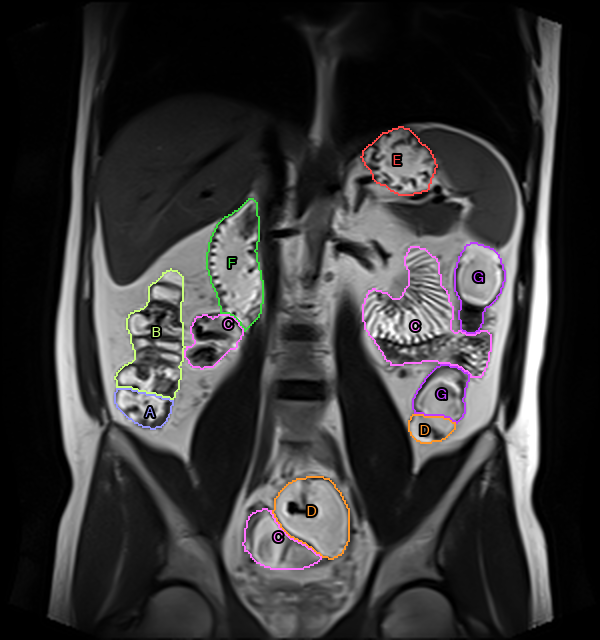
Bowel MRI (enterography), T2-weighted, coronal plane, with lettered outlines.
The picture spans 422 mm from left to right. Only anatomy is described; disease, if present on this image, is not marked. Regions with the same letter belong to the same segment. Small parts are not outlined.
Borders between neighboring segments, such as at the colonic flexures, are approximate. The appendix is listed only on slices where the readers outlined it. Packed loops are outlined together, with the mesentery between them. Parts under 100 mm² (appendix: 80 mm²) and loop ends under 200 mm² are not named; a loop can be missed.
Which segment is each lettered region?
A: cecum
B: ascending colon
C: small bowel
D: sigmoid colon
E: stomach
F: duodenum
G: descending colon